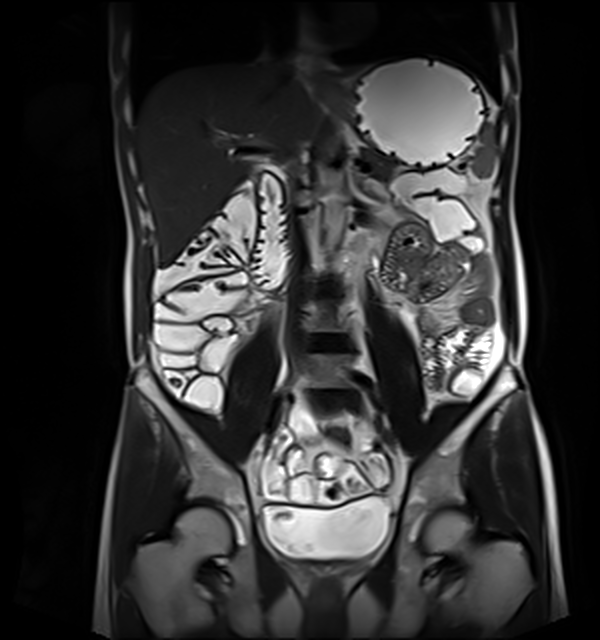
Coronal T2-weighted single-shot (HASTE) MR enterography.
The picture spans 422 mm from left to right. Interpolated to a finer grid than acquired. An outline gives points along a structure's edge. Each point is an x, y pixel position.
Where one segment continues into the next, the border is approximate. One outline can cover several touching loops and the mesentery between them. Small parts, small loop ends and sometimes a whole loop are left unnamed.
This slice shows the stomach to the left of the midline, the duodenum to the right of the midline, the jejunum/ileum on both sides of the midline, the cecum to the right of the midline, the ascending colon to the right of the midline, the descending colon to the left of the midline and the sigmoid colon.
Stomach and bowel:
- Stomach: outline (408, 56) (437, 58) (465, 70) (475, 78) (487, 102) (485, 125) (471, 147) (451, 163) (427, 171) (414, 171) (400, 165) (393, 157) (362, 141) (354, 131) (356, 80) (382, 62)
- Duodenum: outline (262, 168) (275, 170) (285, 184) (293, 259) (283, 295) (264, 293) (254, 287) (248, 281) (246, 269) (258, 237) (256, 222) (260, 216) (254, 180)
- Jejunum/ileum: outline (252, 310) (257, 310) (261, 317) (249, 333) (239, 334) (239, 341) (221, 370) (221, 409) (217, 413) (204, 413) (185, 399) (176, 399) (164, 383) (156, 356) (160, 352) (197, 354) (212, 337) (212, 332) (202, 323) (204, 318) (233, 318); outline (278, 422) (293, 430) (293, 445) (303, 448) (303, 455) (293, 468) (294, 474) (315, 476) (314, 462) (324, 454) (331, 456) (331, 471) (337, 472) (344, 460) (363, 456) (364, 446) (371, 444) (379, 446) (391, 460) (391, 483) (369, 499) (335, 509) (288, 505) (264, 497) (258, 489) (258, 472) (276, 435); outline (404, 220) (425, 224) (440, 242) (457, 242) (468, 254) (485, 254) (489, 258) (489, 293) (495, 321) (491, 326) (493, 347) (485, 367) (480, 369) (464, 359) (457, 349) (424, 341) (456, 321) (458, 306) (466, 299) (462, 293) (463, 283) (458, 283) (428, 307) (412, 305) (401, 293) (380, 287) (370, 277) (372, 258) (382, 253) (390, 230); outline (420, 354) (435, 356) (455, 364) (445, 376) (441, 389) (432, 391) (424, 385) (420, 373)
- Cecum: outline (154, 322) (201, 322) (211, 332) (211, 337) (197, 351) (162, 351) (152, 343) (150, 326)
- Ascending colon: outline (246, 180) (255, 184) (259, 216) (255, 222) (257, 237) (243, 266) (249, 288) (247, 301) (235, 315) (204, 317) (201, 321) (152, 323) (156, 270) (169, 268) (178, 252) (186, 247) (186, 240) (193, 238)
- Descending colon: outline (442, 166) (455, 166) (471, 174) (471, 185) (461, 199) (477, 218) (485, 238) (485, 249) (477, 255) (468, 253) (457, 241) (436, 239) (419, 217) (403, 209) (398, 211) (390, 197) (390, 180) (400, 170) (427, 172)
- Sigmoid colon: outline (320, 424) (345, 426) (351, 434) (351, 447) (346, 449) (341, 443) (328, 439) (318, 429); outline (404, 300) (407, 300) (412, 308) (416, 306) (421, 308) (421, 317) (419, 318) (421, 343) (419, 345) (414, 343) (412, 332) (406, 320) (402, 319) (398, 313) (398, 306); outline (462, 360) (475, 364) (483, 374) (481, 387) (471, 399) (454, 397) (444, 389) (450, 372)